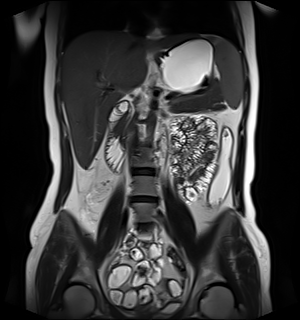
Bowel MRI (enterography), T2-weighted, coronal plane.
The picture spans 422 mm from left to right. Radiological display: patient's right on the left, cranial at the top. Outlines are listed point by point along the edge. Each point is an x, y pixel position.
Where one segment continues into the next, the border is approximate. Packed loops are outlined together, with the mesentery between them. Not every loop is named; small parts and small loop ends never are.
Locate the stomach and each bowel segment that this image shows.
The slice passes through the stomach, the duodenum on the right side, the jejunum/ileum on both sides, the descending colon on the left side and the sigmoid colon on the left side.
The stomach lies at outline (194, 38) (207, 39) (213, 45) (213, 67) (211, 74) (204, 81) (198, 90) (192, 93) (184, 94) (171, 90) (163, 82) (157, 62) (157, 56) (178, 44).
The duodenum lies at outline (123, 99) (128, 100) (130, 110) (126, 116) (123, 117) (113, 127) (112, 131) (122, 136) (120, 141) (125, 148) (126, 156) (121, 171) (119, 173) (115, 173) (108, 167) (104, 159) (104, 145) (109, 130) (107, 116) (111, 108).
The jejunum/ileum lies in 2 separate regions: outline (131, 227) (134, 231) (137, 232) (135, 236) (140, 240) (147, 240) (151, 236) (155, 236) (162, 240) (162, 257) (164, 260) (162, 278) (160, 282) (154, 287) (154, 291) (156, 293) (165, 292) (171, 296) (168, 296) (161, 309) (157, 309) (152, 303) (140, 304) (133, 309) (125, 309) (113, 304) (109, 299) (109, 289) (104, 280) (104, 272) (113, 256) (117, 251) (120, 250) (123, 238), not counting the area inside outline (125, 256) (126, 256) (128, 258) (129, 258) (131, 260) (135, 262) (136, 269) (133, 272) (133, 273) (130, 278) (130, 280) (129, 281) (130, 287) (128, 288) (126, 290) (123, 291) (120, 288) (120, 287) (128, 281) (128, 280) (130, 277) (130, 275) (133, 270) (132, 267) (129, 264) (128, 264) (127, 263) (119, 263) (119, 261) (121, 259) (121, 258) (122, 257) (124, 257); outline (193, 113) (202, 113) (216, 122) (217, 135) (215, 141) (217, 144) (217, 152) (215, 157) (216, 167) (206, 189) (200, 193) (194, 201) (187, 203) (179, 195) (174, 184) (174, 177) (169, 171) (169, 124) (173, 117), not counting the area inside outline (200, 163) (202, 163) (203, 164) (202, 165) (201, 165) (196, 170) (195, 170) (191, 174) (190, 173) (191, 170) (192, 169) (193, 169) (194, 168) (195, 168).
Descending colon: outline (223, 126) (227, 126) (231, 130) (233, 136) (231, 180) (224, 200) (218, 206) (209, 207) (206, 200) (207, 192) (217, 167) (217, 157).
The sigmoid colon lies at outline (163, 278) (173, 278) (176, 280) (182, 288) (181, 294) (177, 297) (174, 297) (165, 291) (160, 285).